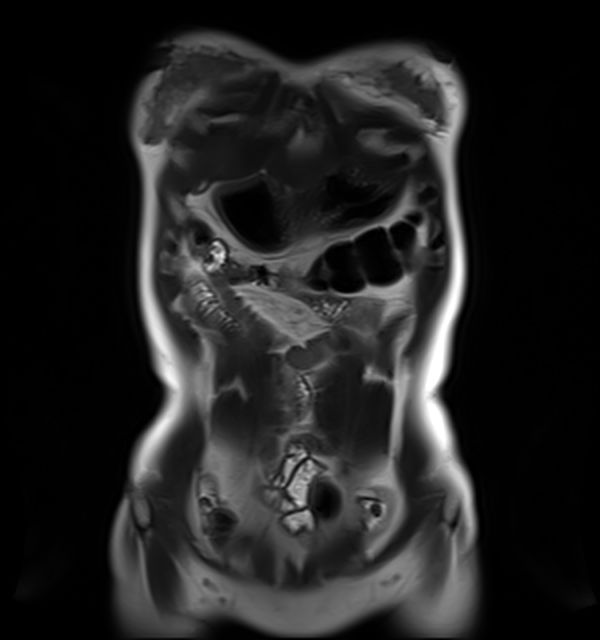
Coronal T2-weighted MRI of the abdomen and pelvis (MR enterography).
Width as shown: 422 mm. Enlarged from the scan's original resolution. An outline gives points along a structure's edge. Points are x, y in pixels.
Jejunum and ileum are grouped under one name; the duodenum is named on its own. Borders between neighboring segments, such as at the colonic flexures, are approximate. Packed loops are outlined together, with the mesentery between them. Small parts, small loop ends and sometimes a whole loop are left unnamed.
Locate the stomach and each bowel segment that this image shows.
Seen on this image: the stomach on both sides of the midline, the jejunum/ileum on both sides of the midline, the cecum on the patient's right, the transverse colon on both sides of the midline, the descending colon on the patient's left and the sigmoid colon.
Stomach: outline (346, 160) (361, 160) (399, 170) (403, 178) (403, 193) (387, 215) (357, 227) (335, 231) (322, 229) (279, 251) (262, 253) (246, 247) (228, 229) (214, 207) (214, 190) (222, 184) (269, 176) (283, 186) (290, 198) (295, 198) (336, 164).
The jejunum/ileum lies in 5 separate regions: outline (196, 280) (205, 280) (220, 302) (222, 292) (212, 280) (227, 284) (250, 310) (283, 336) (283, 341) (275, 349) (260, 345) (244, 329) (237, 317) (233, 327) (208, 325) (198, 313) (198, 304) (190, 293) (190, 286); outline (218, 504) (231, 510) (237, 521) (225, 541) (214, 543) (206, 533) (204, 524) (206, 516); outline (302, 434) (317, 440) (319, 451) (315, 459) (325, 466) (325, 473) (316, 477) (309, 488) (309, 509) (319, 520) (319, 525) (313, 533) (296, 537) (280, 525) (280, 514) (260, 499) (260, 490) (266, 485) (266, 466) (277, 464) (284, 457) (288, 440); outline (282, 290) (303, 290) (310, 296) (331, 294) (340, 298) (379, 300) (381, 315) (373, 325) (345, 326) (371, 348) (371, 363) (353, 353) (326, 355) (315, 367) (292, 367) (286, 363) (284, 356) (288, 346) (301, 348) (306, 343) (306, 334) (323, 332) (332, 324) (324, 321) (309, 303) (306, 305) (290, 299) (280, 293); outline (298, 374) (311, 376) (309, 413) (301, 421) (292, 419) (290, 415) (296, 399) (294, 378).
Cecum: outline (204, 476) (213, 478) (217, 484) (217, 505) (211, 511) (204, 511) (198, 505) (198, 482).
Transverse colon: outline (410, 210) (419, 210) (423, 214) (411, 267) (397, 283) (387, 287) (366, 285) (355, 293) (314, 291) (309, 287) (278, 291) (253, 283) (230, 287) (219, 279) (212, 279) (190, 253) (190, 226) (194, 222) (203, 222) (211, 228) (214, 236) (227, 242) (234, 260) (242, 264) (265, 264) (272, 270) (287, 266) (303, 274) (330, 244) (351, 240) (376, 226) (387, 228).
The descending colon lies at outline (372, 488) (385, 488) (393, 494) (395, 505) (387, 525) (360, 517) (354, 503) (358, 494) (369, 492).
The sigmoid colon occupies outline (322, 474) (329, 474) (337, 482) (343, 496) (343, 513) (331, 521) (320, 521) (310, 509) (310, 488).